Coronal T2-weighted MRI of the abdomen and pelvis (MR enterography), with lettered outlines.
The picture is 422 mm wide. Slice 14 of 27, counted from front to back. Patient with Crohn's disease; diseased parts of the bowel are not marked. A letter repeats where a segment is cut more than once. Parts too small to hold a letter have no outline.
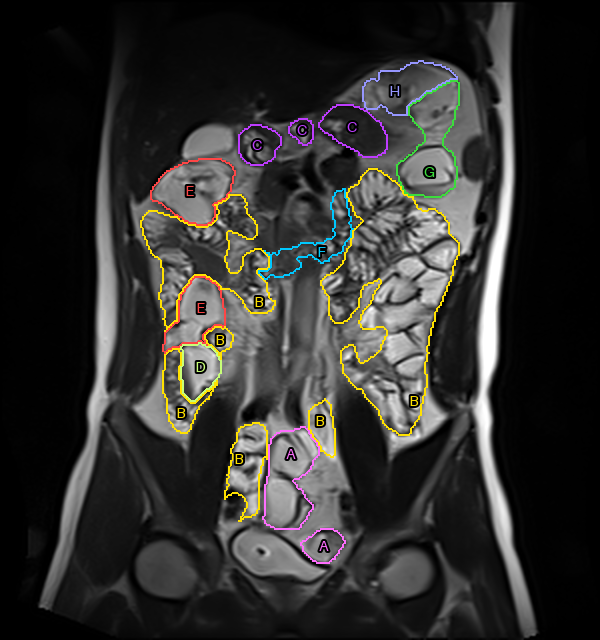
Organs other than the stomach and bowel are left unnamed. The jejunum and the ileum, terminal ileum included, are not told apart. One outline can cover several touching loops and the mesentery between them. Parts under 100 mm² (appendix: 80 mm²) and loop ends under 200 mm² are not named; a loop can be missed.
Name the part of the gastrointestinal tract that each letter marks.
A: sigmoid colon
B: small intestine (jejunum and ileum)
C: stomach
D: cecum
E: ascending colon
F: duodenum
G: descending colon
H: transverse colon